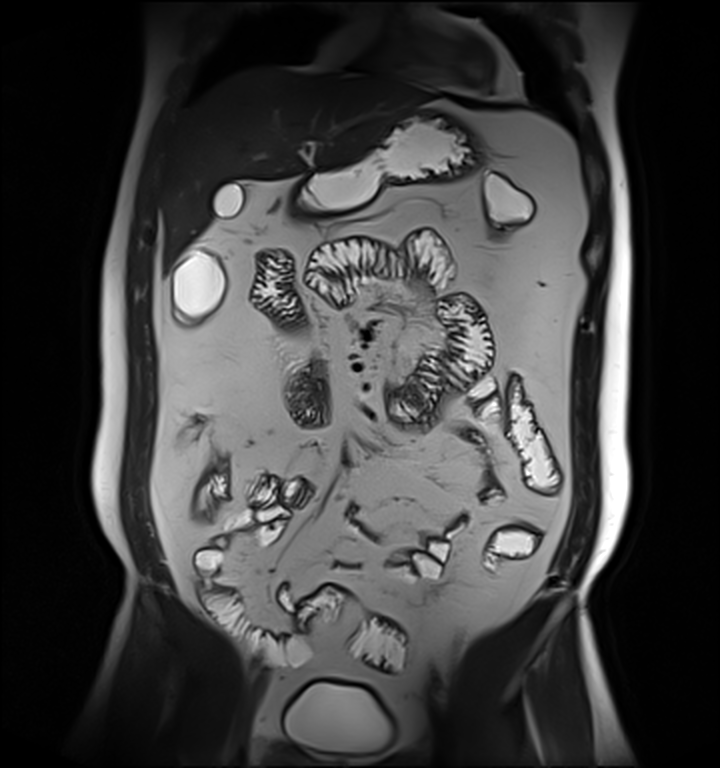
Coronal T2-weighted single-shot (HASTE) MR enterography.
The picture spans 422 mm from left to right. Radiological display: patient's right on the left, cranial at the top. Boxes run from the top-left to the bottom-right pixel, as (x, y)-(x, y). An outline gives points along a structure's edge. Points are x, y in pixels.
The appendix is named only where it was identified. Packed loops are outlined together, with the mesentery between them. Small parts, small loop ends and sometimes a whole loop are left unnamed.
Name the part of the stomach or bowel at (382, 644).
Sigmoid colon.
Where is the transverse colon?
Box (480, 170)-(537, 223).
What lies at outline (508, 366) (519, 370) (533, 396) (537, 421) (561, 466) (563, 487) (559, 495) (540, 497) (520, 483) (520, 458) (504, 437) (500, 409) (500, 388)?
Descending colon.
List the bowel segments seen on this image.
Seen on this image: the stomach on both sides of the midline, the small bowel on both sides of the midline, the ascending colon to the right of the midline, the transverse colon to the left of the midline, the descending colon to the left of the midline and the sigmoid colon.